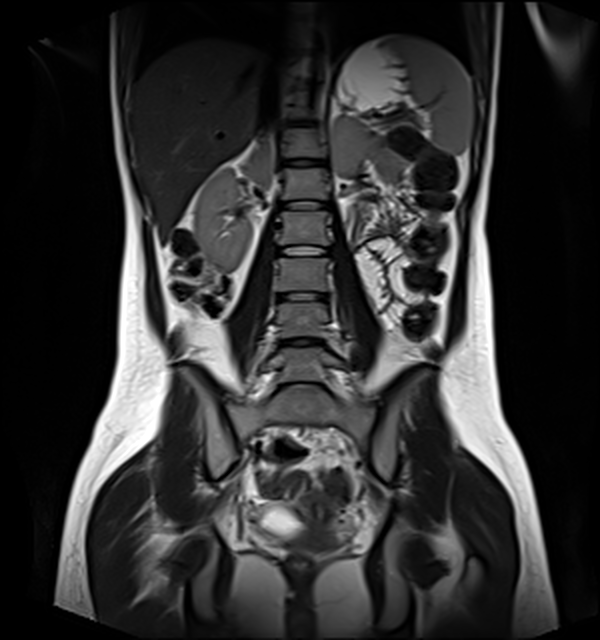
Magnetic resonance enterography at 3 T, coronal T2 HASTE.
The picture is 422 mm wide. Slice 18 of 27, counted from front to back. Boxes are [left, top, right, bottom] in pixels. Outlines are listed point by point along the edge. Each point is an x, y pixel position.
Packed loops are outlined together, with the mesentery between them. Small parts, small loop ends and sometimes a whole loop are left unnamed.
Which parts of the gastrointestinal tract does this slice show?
The slice passes through the stomach on the left side, the small intestine on both sides, the ascending colon on the right side, the descending colon on the left side, the sigmoid colon and the rectum.
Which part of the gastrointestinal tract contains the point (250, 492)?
Small intestine.
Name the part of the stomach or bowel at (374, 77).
Stomach.
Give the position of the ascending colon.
Outline 180,226 191,228 203,261 223,272 231,282 229,303 219,312 217,319 210,319 201,307 190,309 178,303 170,293 170,254 166,246 172,232.
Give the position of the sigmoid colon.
Box [256, 470, 309, 499]; box [266, 436, 307, 461]; box [318, 466, 349, 505].